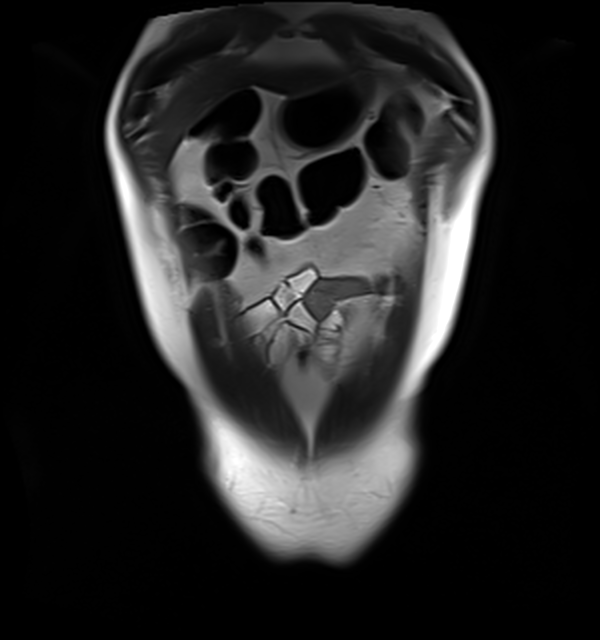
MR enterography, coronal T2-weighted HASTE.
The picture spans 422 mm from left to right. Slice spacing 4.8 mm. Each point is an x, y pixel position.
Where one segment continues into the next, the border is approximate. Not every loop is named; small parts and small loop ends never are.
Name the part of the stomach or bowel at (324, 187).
Transverse colon.
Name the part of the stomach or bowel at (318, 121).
Stomach.
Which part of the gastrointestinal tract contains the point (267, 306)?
Small bowel.
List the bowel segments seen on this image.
The slice passes through the stomach, the small bowel on both sides of the midline and the transverse colon on both sides of the midline.